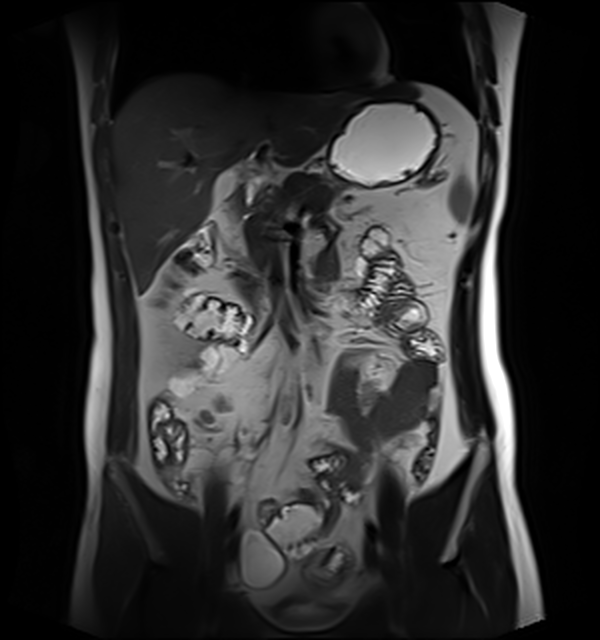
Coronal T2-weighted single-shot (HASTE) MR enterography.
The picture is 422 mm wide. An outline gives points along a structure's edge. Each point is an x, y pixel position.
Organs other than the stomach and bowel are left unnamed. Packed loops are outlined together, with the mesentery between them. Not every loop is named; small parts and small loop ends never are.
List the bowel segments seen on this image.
This slice shows the stomach on the patient's left, the duodenum on the patient's right, the small intestine on both sides of the midline, the cecum on the patient's right, the ascending colon on the patient's right, the transverse colon on both sides of the midline, the descending colon on the patient's left and the sigmoid colon.
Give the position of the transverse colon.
Outline 196,292 215,294 222,302 237,304 257,316 259,321 249,334 249,351 245,357 238,357 236,346 227,339 196,341 174,331 174,310; outline 372,226 383,226 389,232 389,245 370,257 363,275 358,275 356,258 360,255 360,240.
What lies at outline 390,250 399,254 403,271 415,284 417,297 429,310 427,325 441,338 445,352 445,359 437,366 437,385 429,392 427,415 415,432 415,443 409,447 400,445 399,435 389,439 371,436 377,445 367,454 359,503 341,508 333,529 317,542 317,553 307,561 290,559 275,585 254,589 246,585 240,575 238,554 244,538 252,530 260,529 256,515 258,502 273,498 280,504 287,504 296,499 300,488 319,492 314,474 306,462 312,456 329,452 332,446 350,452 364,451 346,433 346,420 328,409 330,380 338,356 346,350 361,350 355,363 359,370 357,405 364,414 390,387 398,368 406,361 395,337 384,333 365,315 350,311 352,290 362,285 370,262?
Small intestine.
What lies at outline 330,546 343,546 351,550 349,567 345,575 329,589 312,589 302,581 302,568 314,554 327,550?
Sigmoid colon.
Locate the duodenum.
Outline 244,180 263,180 265,183 257,196 253,213 240,221 232,215 228,202.
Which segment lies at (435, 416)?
Descending colon.